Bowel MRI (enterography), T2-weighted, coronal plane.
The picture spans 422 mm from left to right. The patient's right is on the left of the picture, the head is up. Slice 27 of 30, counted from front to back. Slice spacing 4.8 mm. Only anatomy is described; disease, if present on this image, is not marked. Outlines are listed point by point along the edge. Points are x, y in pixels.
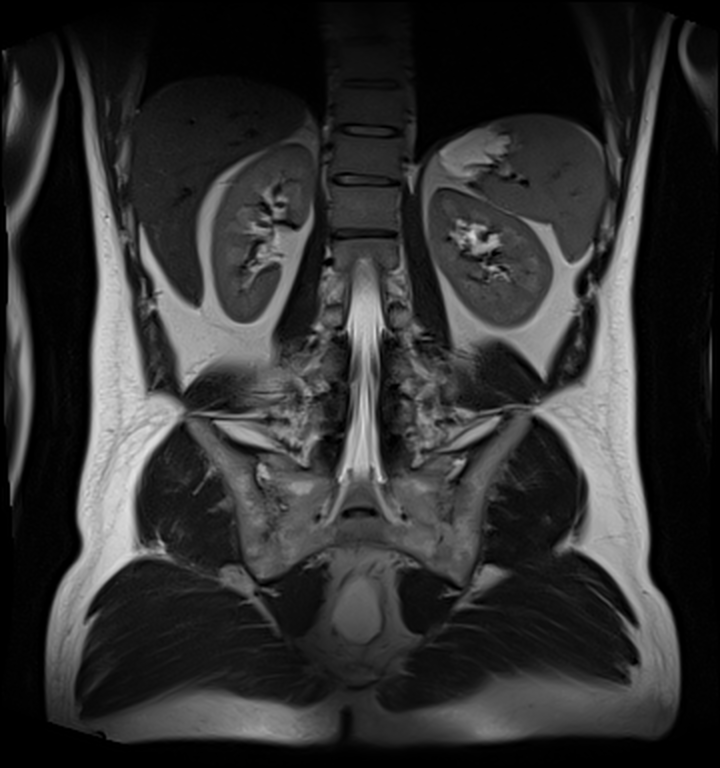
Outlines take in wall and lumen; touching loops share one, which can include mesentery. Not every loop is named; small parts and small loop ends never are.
The stomach occupies outline 482,124 491,124 511,136 513,141 509,153 497,167 473,179 458,179 450,175 438,161 440,146.
Rectum: outline 348,574 365,574 381,588 385,625 381,635 367,645 344,641 330,625 336,590.